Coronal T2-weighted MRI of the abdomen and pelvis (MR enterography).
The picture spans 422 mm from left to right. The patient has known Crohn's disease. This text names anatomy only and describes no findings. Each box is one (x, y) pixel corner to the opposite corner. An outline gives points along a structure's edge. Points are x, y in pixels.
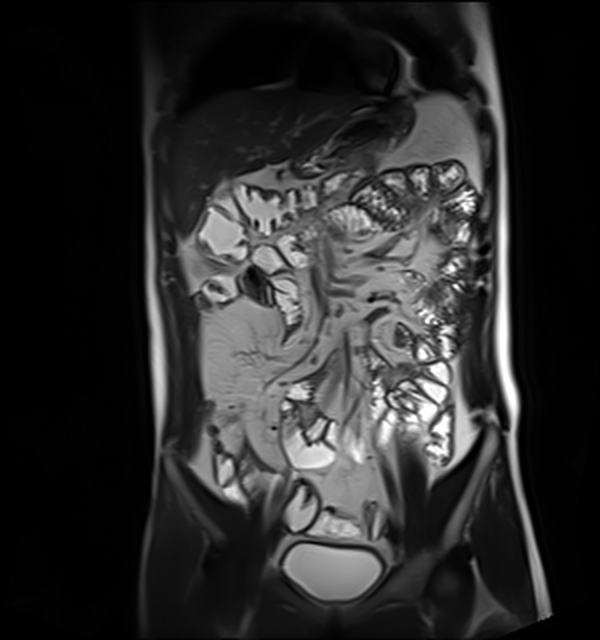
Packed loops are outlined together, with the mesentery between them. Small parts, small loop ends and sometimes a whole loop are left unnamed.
The stomach is seen at outline 394,98 409,102 415,112 413,127 405,141 391,149 362,149 313,177 292,173 290,164 300,154 331,138 348,120 371,112.
The jejunum/ileum appears in 5 parts: outline 448,158 461,160 471,185 481,196 479,209 469,214 473,237 465,249 471,254 471,263 463,274 465,287 457,306 461,320 457,330 459,347 449,360 453,381 447,390 449,395 445,403 425,431 402,433 396,429 387,445 378,447 372,441 372,430 378,422 368,415 372,372 368,371 362,358 366,348 371,346 394,368 400,362 416,363 409,347 394,347 392,326 401,320 420,338 426,335 426,324 410,304 422,288 433,286 440,279 436,268 442,263 442,250 446,249 437,239 428,237 426,230 430,220 416,217 415,205 407,208 409,221 403,227 380,231 363,241 336,241 328,229 303,248 315,256 317,263 311,269 287,266 299,284 299,311 303,321 285,340 283,347 280,340 284,324 279,309 262,307 242,295 223,309 200,313 190,298 200,291 202,282 211,280 216,274 241,274 250,265 248,258 252,246 275,244 284,234 297,236 306,224 326,210 349,202 348,196 358,180 379,176 386,168 403,170 410,164 429,166; outline 212,424 217,426 219,439 223,440 225,449 234,456 242,447 242,432 245,428 251,449 280,476 285,476 285,483 273,498 271,507 262,511 249,503 240,505 226,501 216,493 210,461 210,438 206,433 206,428; box (278, 348) to (339, 471); outline 378,308 389,308 391,311 374,317 373,321 370,321 369,323 360,321 360,318 363,318 366,314 369,314; outline 414,224 421,226 421,239 409,263 400,265 389,259 362,255 379,248 384,242 395,238 396,234 407,232.
The ascending colon occupies box (194, 190) to (249, 269).
The transverse colon is seen at outline 370,158 379,160 375,173 367,177 352,175 331,197 322,201 315,209 286,223 275,233 258,233 240,213 230,195 230,186 234,182 245,182 280,192 290,188 303,188 306,184 317,184 332,174 353,170.
The sigmoid colon lies in 3 separate regions: outline 296,478 311,478 319,488 323,505 335,508 333,517 345,518 352,526 359,524 363,533 351,539 290,535 280,523 280,512 292,493 292,482; box (362, 502) to (385, 541); outline 446,404 455,406 455,451 445,467 436,467 422,448 432,443 428,428 434,416.